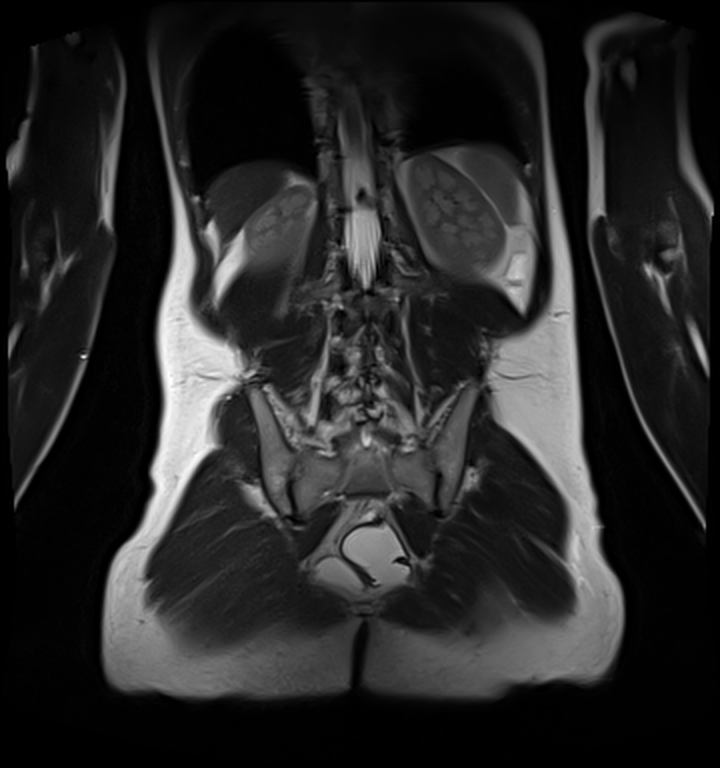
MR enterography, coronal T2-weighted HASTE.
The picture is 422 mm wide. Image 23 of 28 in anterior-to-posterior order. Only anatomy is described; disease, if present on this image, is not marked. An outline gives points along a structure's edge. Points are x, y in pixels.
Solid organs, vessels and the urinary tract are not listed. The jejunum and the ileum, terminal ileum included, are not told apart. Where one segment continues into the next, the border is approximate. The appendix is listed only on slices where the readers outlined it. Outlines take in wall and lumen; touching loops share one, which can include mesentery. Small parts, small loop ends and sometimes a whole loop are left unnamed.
This slice shows the sigmoid colon and the rectum.
The sigmoid colon occupies outline 368,504 375,504 381,510 381,513 365,521 354,523 354,520 360,515 360,508.
The rectum lies at outline 380,514 395,526 409,552 411,575 403,585 376,587 352,597 316,583 312,579 314,562 326,554 335,554 340,538 352,526.